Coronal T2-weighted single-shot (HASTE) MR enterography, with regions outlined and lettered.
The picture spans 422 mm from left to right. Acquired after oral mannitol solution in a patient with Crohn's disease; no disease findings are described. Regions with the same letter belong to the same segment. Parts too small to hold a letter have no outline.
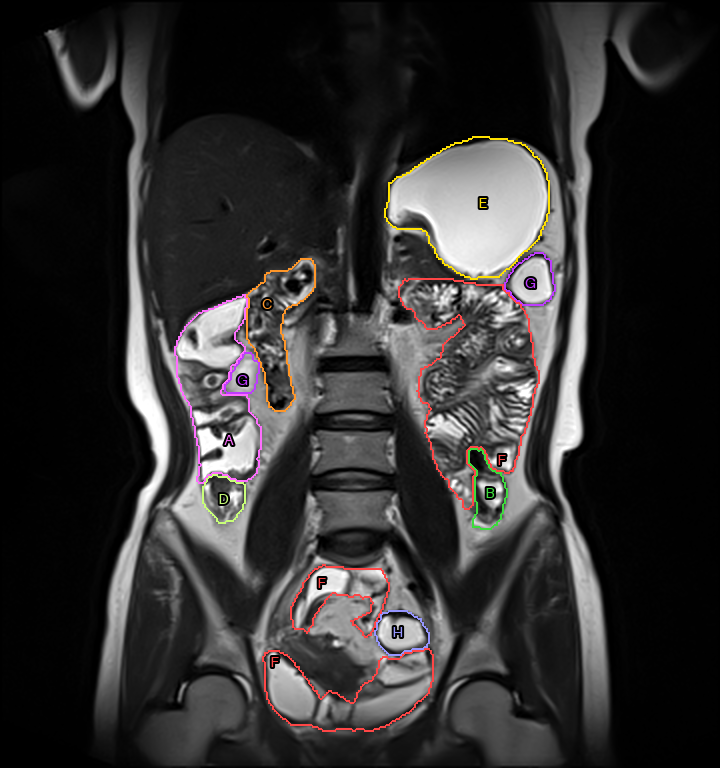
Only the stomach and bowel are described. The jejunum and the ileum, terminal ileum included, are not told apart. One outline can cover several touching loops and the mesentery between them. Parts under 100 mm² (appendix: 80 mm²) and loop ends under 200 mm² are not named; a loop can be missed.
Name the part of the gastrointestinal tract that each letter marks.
A: ascending colon
B: descending colon
C: duodenum
D: cecum
E: stomach
F: jejunum/ileum
G: transverse colon
H: sigmoid colon